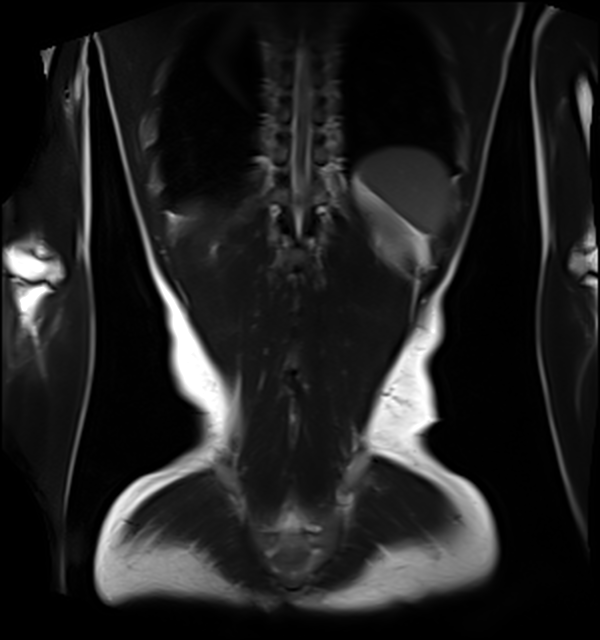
Coronal T2-weighted single-shot (HASTE) MR enterography.
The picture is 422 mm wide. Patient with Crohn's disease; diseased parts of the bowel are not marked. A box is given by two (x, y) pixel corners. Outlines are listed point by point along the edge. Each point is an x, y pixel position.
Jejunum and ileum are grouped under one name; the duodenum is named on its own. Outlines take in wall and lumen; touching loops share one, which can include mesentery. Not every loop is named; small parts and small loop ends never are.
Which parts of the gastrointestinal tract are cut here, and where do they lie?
No stomach, small bowel, colon or rectum is identified on this slice.